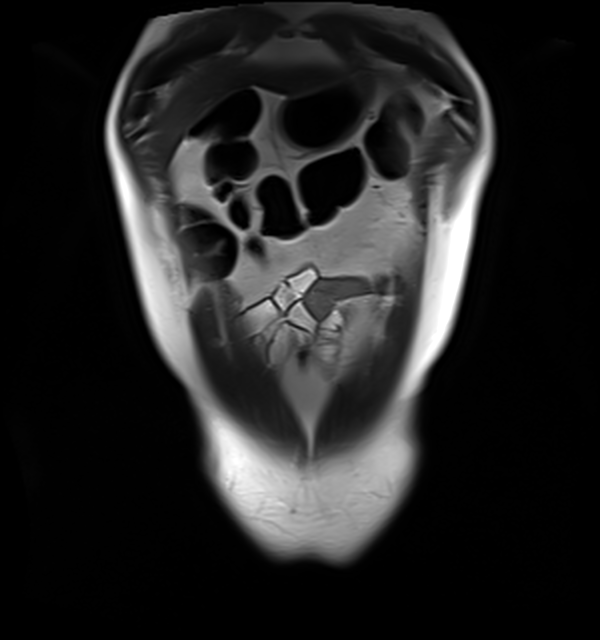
Coronal T2-weighted single-shot (HASTE) MR enterography.
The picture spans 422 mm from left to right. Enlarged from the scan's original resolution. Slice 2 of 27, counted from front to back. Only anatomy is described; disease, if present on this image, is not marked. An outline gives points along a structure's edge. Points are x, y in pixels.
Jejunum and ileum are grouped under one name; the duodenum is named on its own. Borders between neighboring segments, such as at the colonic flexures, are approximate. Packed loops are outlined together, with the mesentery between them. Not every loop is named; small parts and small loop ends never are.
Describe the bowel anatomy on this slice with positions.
Stomach: outline 360,72 369,72 373,76 373,95 369,109 353,135 325,151 296,149 282,137 278,129 278,108 286,98 337,84.
Jejunum/ileum, 3 separate parts: outline 220,242 231,242 237,259 231,273 218,279 212,277 208,260 218,251 220,246 216,244; outline 308,264 313,264 320,276 360,280 368,276 401,276 403,283 399,293 376,293 372,289 367,295 352,295 333,302 334,306 341,306 347,316 333,363 328,363 315,345 309,346 305,357 298,357 298,348 288,343 287,357 270,367 270,348 254,345 242,331 240,318 230,307 228,292 239,298 242,308 247,308 269,296 288,274, excluding the area inside outline 278,320 281,320 281,321 280,321 279,323 275,326 275,329 273,330 273,333 269,336 269,339 266,339 266,336 264,335 264,332 265,332 266,330 267,330 268,328 272,325 272,324 275,324; outline 250,236 257,236 263,242 269,254 267,267 260,265 257,255 244,249 244,242.
Transverse colon, 2 separate parts: outline 240,88 255,90 263,100 263,113 247,138 255,144 261,165 249,179 235,182 251,208 251,225 247,229 238,229 230,221 228,206 214,199 212,190 204,181 204,152 210,144 194,143 186,135 186,126 192,118 217,106; outline 398,90 409,90 423,112 421,135 416,135 403,117 397,120 399,133 409,148 407,173 395,181 384,181 370,171 367,185 353,205 342,209 327,225 310,227 291,241 260,235 260,210 254,199 258,180 268,174 279,174 293,184 304,164 350,146 361,148 366,128 378,117 388,96.